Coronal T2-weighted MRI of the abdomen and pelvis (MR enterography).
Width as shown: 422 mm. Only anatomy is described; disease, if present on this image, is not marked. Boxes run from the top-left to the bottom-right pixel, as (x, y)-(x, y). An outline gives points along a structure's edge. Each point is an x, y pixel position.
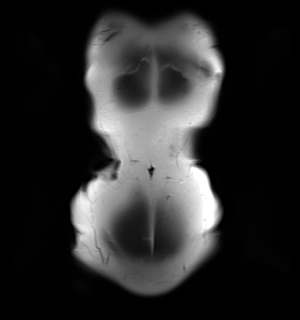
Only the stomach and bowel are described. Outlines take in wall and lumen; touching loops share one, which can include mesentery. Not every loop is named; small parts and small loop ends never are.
This image shows no part of the stomach, small intestine, colon or rectum.